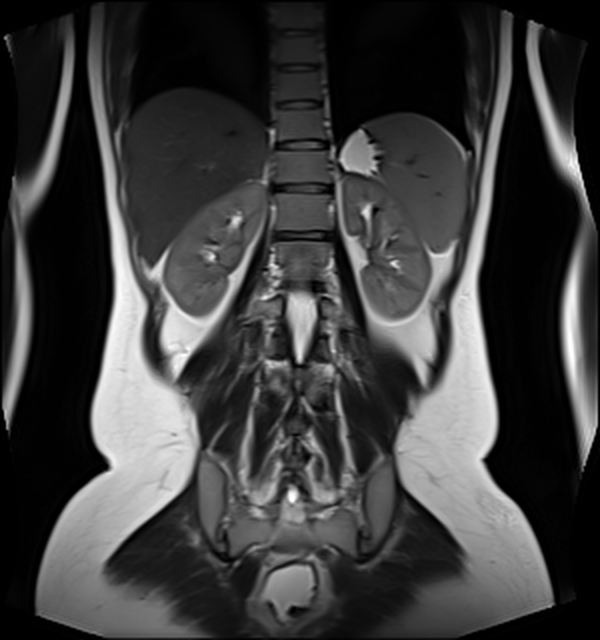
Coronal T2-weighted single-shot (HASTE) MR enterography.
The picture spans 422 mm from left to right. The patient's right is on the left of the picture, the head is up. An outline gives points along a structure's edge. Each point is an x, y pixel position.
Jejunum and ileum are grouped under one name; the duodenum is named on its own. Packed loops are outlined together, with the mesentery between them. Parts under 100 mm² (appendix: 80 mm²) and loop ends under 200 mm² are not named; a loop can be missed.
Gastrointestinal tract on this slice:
- Stomach: outline 356,128 365,128 383,152 379,171 373,177 344,173 336,163 340,144
- Rectum: outline 288,560 311,562 317,570 319,585 311,609 297,621 282,625 276,621 270,606 262,601 260,590 266,572